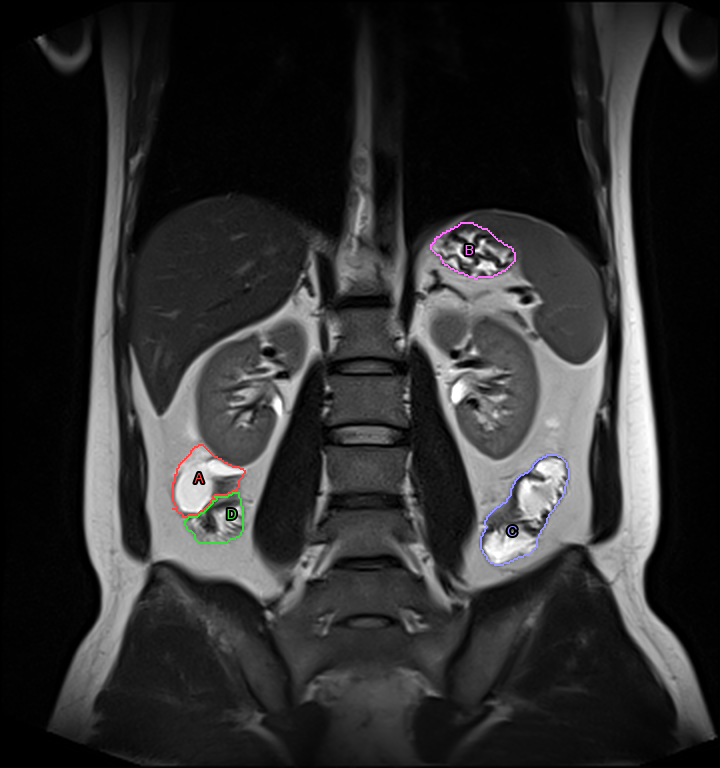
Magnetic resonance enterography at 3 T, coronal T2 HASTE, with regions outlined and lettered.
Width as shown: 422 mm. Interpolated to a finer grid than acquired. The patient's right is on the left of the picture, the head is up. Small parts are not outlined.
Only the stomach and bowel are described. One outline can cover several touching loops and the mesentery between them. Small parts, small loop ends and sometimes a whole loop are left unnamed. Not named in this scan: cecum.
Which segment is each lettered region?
A: ascending colon
B: stomach
C: descending colon
D: jejunum/ileum